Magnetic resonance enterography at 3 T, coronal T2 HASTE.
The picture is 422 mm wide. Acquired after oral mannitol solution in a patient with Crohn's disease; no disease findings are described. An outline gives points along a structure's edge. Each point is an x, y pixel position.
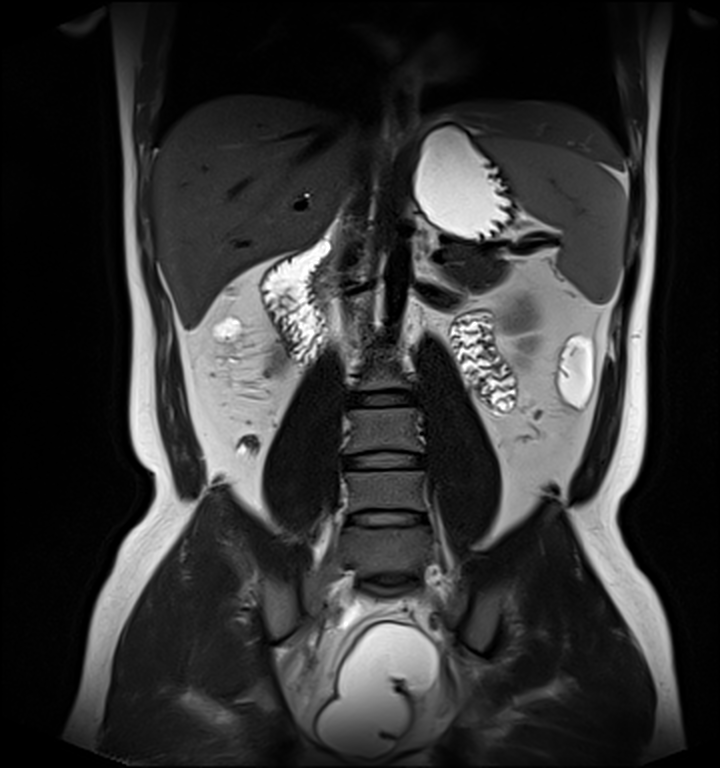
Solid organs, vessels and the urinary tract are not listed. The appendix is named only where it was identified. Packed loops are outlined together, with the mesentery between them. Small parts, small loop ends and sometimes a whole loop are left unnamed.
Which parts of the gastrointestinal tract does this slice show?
Seen on this image: the stomach on the left side, the duodenum on the right side, the small intestine on the left side, the appendix on the right side, the ascending colon on the right side, the descending colon on the left side, the sigmoid colon and the rectum.
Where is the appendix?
Outline 242,434 255,434 257,436 259,451 255,455 252,455 247,449 243,451 236,449 236,442.
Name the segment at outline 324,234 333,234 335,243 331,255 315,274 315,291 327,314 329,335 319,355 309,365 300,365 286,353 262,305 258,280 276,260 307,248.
Duodenum.
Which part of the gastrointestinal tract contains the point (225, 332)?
Ascending colon.
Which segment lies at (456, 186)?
Stomach.
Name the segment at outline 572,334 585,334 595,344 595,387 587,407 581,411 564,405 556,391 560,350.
Descending colon.